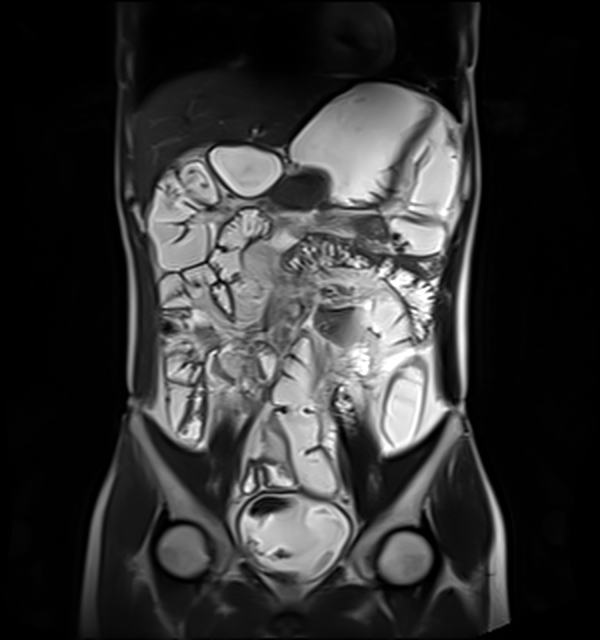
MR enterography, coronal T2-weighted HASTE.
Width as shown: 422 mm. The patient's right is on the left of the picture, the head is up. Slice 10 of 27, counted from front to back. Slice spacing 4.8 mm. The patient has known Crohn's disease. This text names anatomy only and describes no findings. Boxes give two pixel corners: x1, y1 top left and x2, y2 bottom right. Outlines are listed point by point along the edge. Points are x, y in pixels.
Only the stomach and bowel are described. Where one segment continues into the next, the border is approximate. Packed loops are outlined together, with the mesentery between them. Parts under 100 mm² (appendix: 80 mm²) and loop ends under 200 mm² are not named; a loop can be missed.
The slice passes through the stomach on both sides, the small bowel on both sides, the ascending colon on the right side, the transverse colon on both sides, the descending colon on the left side and the sigmoid colon.
The stomach occupies outline 368,78 385,78 419,88 435,98 437,106 433,121 419,134 405,158 393,197 379,209 356,211 326,207 326,176 313,169 296,171 288,165 285,177 257,199 230,195 210,173 204,159 210,146 239,140 259,144 283,156 288,140 322,102 350,84.
Small bowel, 4 separate parts: outline 242,206 257,206 267,212 275,229 267,241 254,241 243,252 245,289 235,294 235,321 224,317 207,291 193,305 207,312 219,329 234,340 246,344 265,340 275,348 280,360 284,356 285,359 279,366 281,371 277,372 279,377 271,391 264,389 257,399 246,399 237,389 231,393 210,393 203,439 197,447 190,447 176,437 166,415 162,369 164,350 156,282 166,272 181,272 203,264 216,245 222,224, not counting the area inside outline 194,330 197,337 209,348 209,357 205,361 196,357 195,345 188,345 188,332 and outline 234,360 253,360 255,369 244,367 243,371 236,377 232,371; box x1=240 y1=456 x2=297 y2=495; outline 366,214 379,214 385,218 392,252 416,258 441,258 433,331 429,339 417,347 413,341 408,341 414,333 414,322 402,296 391,285 374,277 371,271 338,267 329,273 308,277 288,273 280,265 282,254 291,250 304,234 331,232 351,238 354,218; outline 328,286 345,288 349,292 351,303 357,306 357,321 349,343 356,340 367,342 369,353 379,366 375,370 375,387 371,391 364,391 360,382 351,377 346,377 341,382 347,401 357,412 357,435 348,439 342,431 333,457 322,445 322,434 332,423 330,398 346,367 346,352 350,344 332,343 310,325 310,318 322,301 322,288.
The ascending colon lies at outline 188,160 201,160 207,166 221,192 219,205 206,205 178,179 178,168.
The transverse colon appears in 3 parts: outline 170,168 177,168 177,179 200,202 231,210 231,217 215,234 215,245 207,259 179,271 162,271 156,265 144,227 152,188; box x1=268 y1=228 x2=297 y2=251; outline 438,120 443,120 447,127 437,134 423,152 417,177 405,201 401,197 396,199 394,192 400,183 406,158 414,149 420,134.
The descending colon appears in 2 parts: box x1=380 y1=356 x2=427 y2=455; outline 446,128 461,160 461,183 447,216 447,239 437,255 406,255 394,247 388,233 388,222 406,207 406,198 418,177 424,152.
Sigmoid colon, 2 separate parts: outline 304,332 311,336 315,346 317,377 311,388 311,401 323,426 321,445 331,456 339,484 337,495 329,501 312,499 300,491 286,459 286,442 272,417 272,386 280,377 282,362 290,353 290,346; outline 388,286 401,296 411,316 413,333 407,341 413,342 415,349 395,367 384,369 378,365 380,342 369,329 358,323 358,306 352,300 365,298 372,290 383,290.